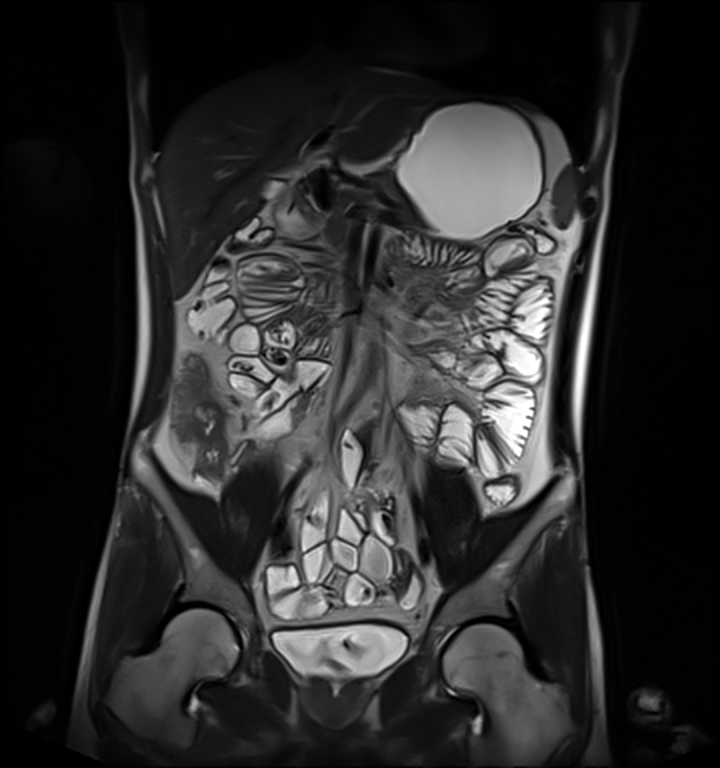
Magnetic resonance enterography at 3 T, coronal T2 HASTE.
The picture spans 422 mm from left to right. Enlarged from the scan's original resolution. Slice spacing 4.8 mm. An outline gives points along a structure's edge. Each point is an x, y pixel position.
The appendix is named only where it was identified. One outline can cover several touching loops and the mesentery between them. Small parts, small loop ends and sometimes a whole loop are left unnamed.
Seen on this image: the stomach on both sides of the midline, the duodenum, the small intestine on both sides of the midline, the appendix to the right of the midline, the cecum to the right of the midline, the ascending colon to the right of the midline, the transverse colon to the left of the midline, the descending colon to the left of the midline and the sigmoid colon.
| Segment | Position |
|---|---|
| stomach | outline (292, 190) (312, 206) (319, 204) (327, 208) (317, 220) (317, 235) (311, 241) (296, 243) (282, 239) (276, 233) (272, 219) (274, 202) (284, 192); outline (470, 98) (509, 104) (535, 124) (545, 150) (545, 189) (539, 203) (511, 227) (462, 243) (432, 237) (398, 187) (392, 160) (432, 108) |
| duodenum | outline (310, 274) (329, 276) (339, 284) (341, 299) (335, 311) (322, 309) (316, 296) (308, 291) (306, 278); outline (406, 230) (417, 230) (439, 240) (449, 252) (449, 261) (441, 267) (398, 269) (390, 255) (390, 242) |
| small intestine | outline (260, 252) (285, 254) (305, 272) (305, 285) (293, 305) (303, 302) (308, 310) (323, 318) (329, 336) (327, 359) (331, 364) (329, 377) (297, 400) (293, 431) (271, 441) (260, 439) (253, 425) (246, 427) (252, 402) (228, 385) (226, 360) (230, 350) (213, 339) (202, 339) (186, 325) (186, 314) (198, 303) (202, 284) (220, 256) (229, 262) (227, 293) (237, 306) (227, 327) (240, 320) (249, 324) (242, 315) (236, 272) (240, 262); outline (208, 396) (225, 410) (225, 437) (229, 447) (235, 447) (223, 460) (225, 467) (229, 468) (225, 477) (202, 487) (196, 485) (192, 477) (202, 426) (194, 419) (190, 408) (200, 398); outline (322, 492) (327, 492) (331, 500) (330, 534) (336, 527) (338, 510) (358, 496) (372, 508) (388, 494) (395, 496) (393, 555) (397, 573) (391, 587) (397, 593) (395, 597) (382, 595) (365, 607) (334, 607) (319, 619) (282, 621) (268, 609) (262, 572) (270, 562) (300, 563) (300, 522); outline (504, 232) (525, 236) (533, 248) (531, 259) (539, 273) (553, 280) (553, 315) (541, 346) (545, 375) (535, 388) (537, 413) (525, 451) (505, 473) (486, 479) (475, 469) (446, 463) (433, 451) (416, 449) (394, 412) (422, 376) (439, 384) (446, 396) (457, 394) (476, 404) (480, 401) (475, 389) (432, 363) (434, 350) (460, 349) (466, 337) (462, 314) (470, 311) (474, 297) (471, 291) (450, 293) (444, 287) (444, 272) (440, 268) (450, 261) (450, 252) (440, 240) (473, 244) (483, 250) |
| appendix | outline (246, 438) (253, 440) (253, 447) (245, 452) (237, 467) (233, 469) (226, 467) (224, 463) (226, 456) |
| cecum | outline (184, 360) (193, 366) (193, 395) (199, 398) (189, 408) (193, 419) (201, 426) (197, 445) (193, 441) (180, 443) (172, 431) (178, 386) (184, 377) |
| ascending colon | outline (192, 352) (199, 354) (209, 368) (211, 387) (207, 397) (196, 397) (194, 395) (194, 382) (192, 381) (192, 368) (194, 366) (186, 359) (186, 356) |
| transverse colon | outline (520, 224) (531, 224) (551, 234) (557, 240) (557, 249) (549, 255) (534, 253) (532, 240) (516, 229) |
| descending colon | outline (502, 474) (517, 474) (521, 478) (521, 491) (507, 507) (494, 509) (482, 493) (482, 484) (484, 480) |
| sigmoid colon | outline (344, 428) (354, 432) (365, 428) (371, 434) (367, 459) (353, 491) (346, 489) (340, 467) (338, 434); outline (400, 546) (407, 552) (411, 567) (415, 564) (425, 576) (423, 597) (415, 609) (402, 609) (396, 603) (400, 596) (392, 587) (398, 573) (394, 550) |